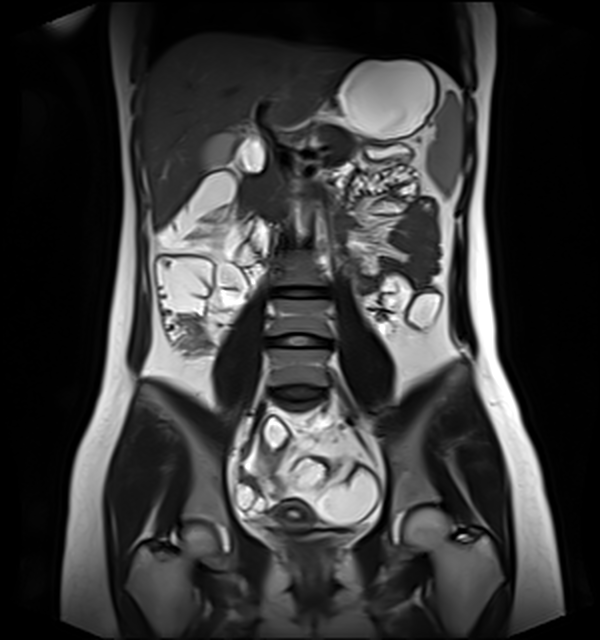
Coronal T2-weighted single-shot (HASTE) MR enterography.
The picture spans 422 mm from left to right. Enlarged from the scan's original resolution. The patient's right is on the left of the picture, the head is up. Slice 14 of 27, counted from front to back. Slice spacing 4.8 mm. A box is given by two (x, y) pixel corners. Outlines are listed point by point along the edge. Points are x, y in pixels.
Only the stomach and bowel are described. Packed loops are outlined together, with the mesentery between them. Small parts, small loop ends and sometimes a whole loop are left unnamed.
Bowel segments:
- Stomach: box (332, 58)-(439, 141)
- Duodenum: box (232, 136)-(267, 175); outline (244, 210) (257, 212) (266, 220) (281, 224) (271, 257) (265, 262) (265, 267) (240, 235) (236, 216); box (324, 162)-(351, 203)
- Small intestine: box (216, 228)-(265, 311); box (240, 450)-(257, 477); box (304, 412)-(335, 435); outline (354, 160) (368, 172) (381, 170) (388, 164) (409, 164) (419, 172) (419, 191) (424, 196) (435, 198) (439, 206) (439, 271) (431, 278) (429, 287) (413, 294) (393, 331) (387, 335) (376, 329) (362, 305) (352, 262) (359, 262) (364, 272) (375, 274) (378, 256) (403, 260) (406, 256) (386, 241) (388, 232) (400, 216) (386, 217) (374, 213) (373, 197) (364, 197) (351, 207) (348, 205) (348, 186) (352, 177) (352, 164) (348, 162)
- Cecum: box (160, 314)-(211, 359)
- Ascending colon: outline (216, 168) (233, 168) (239, 174) (239, 191) (231, 200) (233, 209) (223, 221) (204, 221) (189, 236) (209, 246) (209, 251) (199, 257) (215, 262) (215, 287) (207, 300) (207, 313) (203, 319) (181, 313) (164, 313) (160, 317) (154, 258) (162, 248) (156, 243) (156, 230) (200, 183) (200, 178)
- Descending colon: box (362, 142)-(415, 165); box (404, 286)-(443, 331)
- Sigmoid colon: box (258, 414)-(293, 497); box (288, 456)-(343, 489); box (316, 462)-(379, 521)